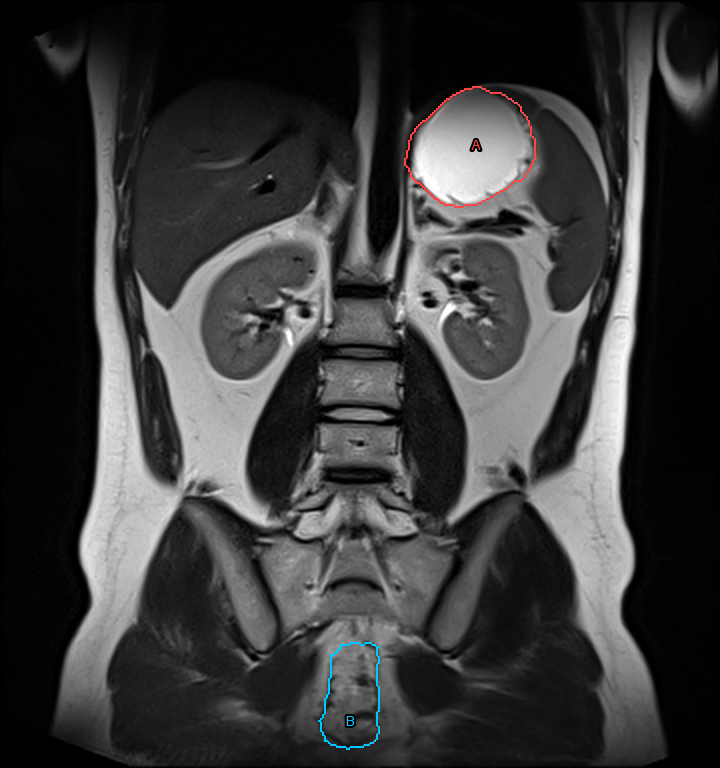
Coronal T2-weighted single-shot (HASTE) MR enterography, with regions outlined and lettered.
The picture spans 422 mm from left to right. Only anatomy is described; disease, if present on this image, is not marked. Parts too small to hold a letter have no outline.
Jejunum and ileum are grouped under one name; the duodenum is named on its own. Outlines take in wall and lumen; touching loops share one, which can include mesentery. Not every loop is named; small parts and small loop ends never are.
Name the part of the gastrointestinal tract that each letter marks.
A: stomach
B: rectum